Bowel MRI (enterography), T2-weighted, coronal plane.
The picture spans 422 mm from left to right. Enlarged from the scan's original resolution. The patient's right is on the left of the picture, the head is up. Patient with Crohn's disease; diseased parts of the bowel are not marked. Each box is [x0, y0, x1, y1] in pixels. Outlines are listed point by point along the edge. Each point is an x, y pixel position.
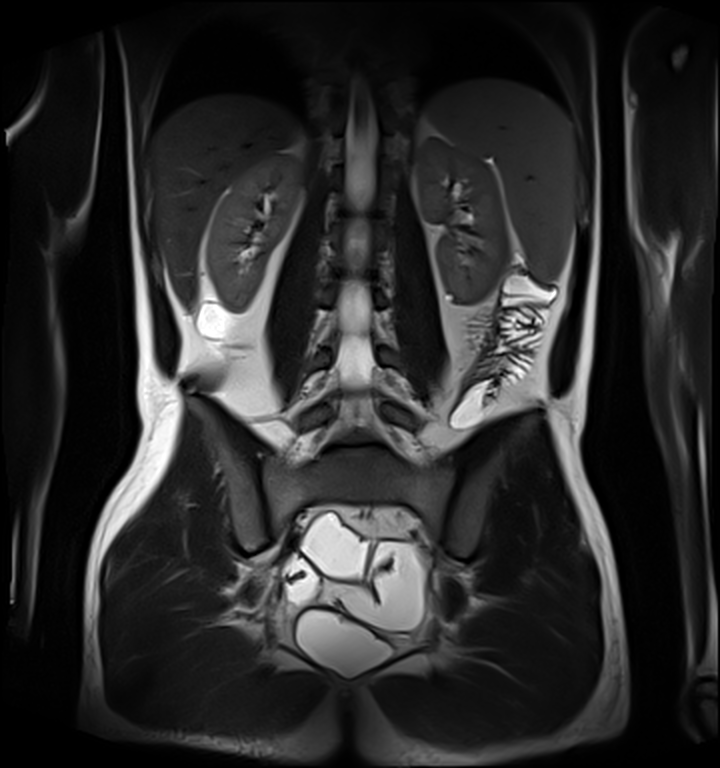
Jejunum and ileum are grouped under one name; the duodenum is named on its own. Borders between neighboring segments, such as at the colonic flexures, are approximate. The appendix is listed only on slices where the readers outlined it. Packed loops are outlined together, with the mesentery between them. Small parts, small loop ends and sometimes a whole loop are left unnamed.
{"small intestine": "box [282, 550, 319, 609]; box [464, 302, 543, 405]", "ascending colon": "box [192, 296, 231, 359]", "descending colon": "outline 490,374 495,375 483,392 483,399 489,407 479,419 474,419 460,409 458,388 464,378 470,384 477,384; outline 516,252 525,258 527,271 534,280 542,286 559,288 559,295 549,306 545,319 540,308 531,301 521,305 508,303 496,307 495,311 492,309 492,300", "sigmoid colon": "outline 322,510 337,512 342,520 375,538 378,544 384,538 405,540 423,550 425,603 423,623 417,633 392,635 384,631 376,609 378,588 371,579 359,583 328,579 304,557 298,547 300,522, excluding the area inside outline 386,562 389,562 391,564 391,567 389,569 384,569 377,577 374,577 372,579 372,576 378,570 381,570 384,567 384,564; outline 456,400 459,400 459,409 475,424 469,429 458,431 448,425 448,412", "rectum": "outline 324,580 367,586 371,590 377,616 371,621 379,624 381,637 395,646 391,661 355,679 344,679 304,659 292,641 292,620 318,601 318,586"}